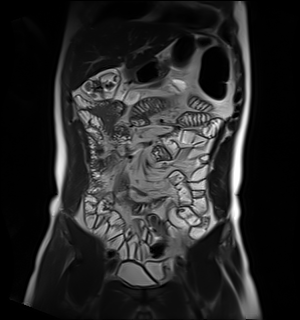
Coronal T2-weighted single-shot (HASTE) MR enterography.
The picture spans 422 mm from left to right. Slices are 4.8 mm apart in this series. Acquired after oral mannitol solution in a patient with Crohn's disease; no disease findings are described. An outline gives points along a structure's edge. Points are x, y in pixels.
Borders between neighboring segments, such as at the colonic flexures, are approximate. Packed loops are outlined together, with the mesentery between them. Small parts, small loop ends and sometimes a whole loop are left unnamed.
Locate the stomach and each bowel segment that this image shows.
The stomach occupies outline 154,57 163,62 168,68 168,71 160,80 139,84 124,76 123,71 125,68 130,69 137,65 141,65.
The small intestine lies in 2 separate regions: outline 77,94 84,99 93,102 115,100 122,102 126,106 125,112 118,118 116,123 127,127 131,135 130,142 127,144 119,144 116,141 112,140 108,134 104,133 102,142 96,149 96,154 98,156 101,155 97,163 101,169 103,169 105,164 103,158 112,153 116,154 116,161 111,164 100,176 100,180 103,185 101,193 112,191 115,177 120,173 125,173 129,182 128,195 136,203 148,203 152,199 162,196 171,196 173,200 176,202 178,200 177,191 169,181 167,176 173,170 177,169 188,177 195,169 196,167 192,161 183,156 178,155 171,160 156,161 151,153 155,146 162,145 165,139 171,134 176,125 176,119 182,113 196,110 187,104 190,96 195,95 203,100 208,101 213,106 213,109 210,113 214,117 220,117 224,121 210,154 211,157 209,161 209,171 206,176 205,190 207,210 204,212 201,217 201,222 197,226 194,226 188,232 177,230 173,233 174,237 168,234 167,238 164,225 164,222 167,220 166,210 168,203 166,201 140,215 132,214 131,205 120,205 117,201 113,205 113,208 121,215 124,220 125,226 132,229 132,235 134,233 140,234 138,225 133,220 137,218 143,219 149,230 152,238 152,243 147,252 149,258 142,263 138,263 132,260 121,260 117,252 114,249 109,248 105,240 93,234 84,222 83,199 89,180 88,137 86,135 84,124 77,114 77,105 73,99, not counting the area inside outline 190,127 193,127 194,128 188,128 and outline 177,140 178,141 179,141 179,142 180,143 181,144 182,144 183,145 184,145 185,146 180,146 180,145 178,143 178,142 177,141; outline 176,94 178,95 177,102 149,116 149,124 144,126 130,126 129,113 132,106 137,102 146,97 155,96 163,98.
The ascending colon appears in 2 parts: outline 100,144 102,144 105,146 105,151 103,154 98,155 97,149 99,147; outline 100,158 102,158 103,159 103,163 104,164 104,167 103,168 101,168 99,166 98,161.
The transverse colon lies in 3 separate regions: outline 107,69 118,69 121,77 120,82 124,88 127,90 137,89 144,93 146,96 132,105 127,105 122,101 115,99 104,99 99,101 91,100 80,89 81,85 90,77; outline 184,35 192,35 195,38 209,36 212,39 212,44 205,49 197,46 187,66 178,68 174,66 173,63 171,66 168,66 165,60 172,56 172,46 180,37; outline 174,78 181,79 186,83 186,88 180,93 168,90 168,85 172,83 172,79.
The descending colon lies in 2 separate regions: outline 208,206 208,210 207,211 207,212 211,217 211,221 210,222 206,231 197,239 192,239 191,238 190,238 187,235 186,233 188,233 194,227 197,227 202,222 202,217 204,215 205,212 206,212 208,210; outline 216,43 220,43 230,57 228,90 226,96 220,100 215,100 209,97 203,92 198,84 201,56 208,47.
Sigmoid colon, 2 separate parts: outline 168,257 173,259 173,268 167,273 165,278 155,280 145,270 143,263 147,261 158,261; outline 148,213 157,214 163,221 164,230 166,233 166,248 165,254 160,257 152,257 151,253 149,252 149,248 157,241 158,238 151,228 149,222 145,219 145,216.